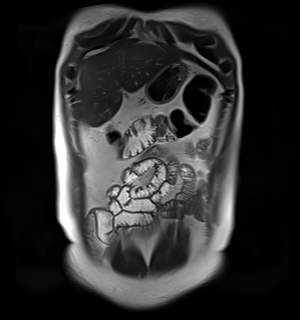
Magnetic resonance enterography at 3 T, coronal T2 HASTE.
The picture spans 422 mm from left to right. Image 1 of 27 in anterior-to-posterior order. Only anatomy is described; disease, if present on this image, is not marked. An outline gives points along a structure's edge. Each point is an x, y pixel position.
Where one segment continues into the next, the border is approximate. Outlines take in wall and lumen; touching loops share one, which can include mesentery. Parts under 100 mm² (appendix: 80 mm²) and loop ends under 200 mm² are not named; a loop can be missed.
Seen on this image: the stomach, the jejunum/ileum on both sides of the midline and the transverse colon on both sides of the midline.
Stomach: outline 175,62 182,62 186,65 188,73 185,80 171,100 160,104 154,103 146,94 145,88 148,82 156,71.
The jejunum/ileum appears in 2 parts: outline 154,145 157,145 161,149 159,157 163,161 165,161 169,157 173,157 177,160 179,164 187,164 194,170 195,180 193,185 193,195 196,194 196,190 199,187 201,189 202,199 201,218 195,218 192,215 186,215 182,218 164,218 158,216 151,224 147,226 133,226 128,235 114,235 107,244 102,242 96,235 95,225 88,219 88,213 93,208 106,208 108,206 109,198 106,195 106,191 114,184 121,185 121,175 123,171 134,162 144,159 140,156, excluding the area inside outline 150,169 153,169 153,172 149,181 144,185 138,185 137,181 139,177 and outline 179,177 182,181 182,185 180,190 178,191 172,198 164,200 164,199 168,196 171,192 171,189 176,184; outline 201,139 206,139 208,142 205,150 207,155 204,157 200,157 198,155 198,152 200,151 197,150 193,152 193,156 190,157 186,151 188,143 193,148 195,148 197,143.
The transverse colon is seen at outline 196,74 209,75 217,83 217,88 211,96 211,107 206,120 199,124 188,135 177,138 173,141 156,141 137,155 126,159 120,159 118,157 118,148 115,145 109,144 105,137 106,127 111,125 122,134 135,120 144,116 156,114 163,114 167,116 175,108 180,108 184,111 185,107 182,102 182,92 186,84.